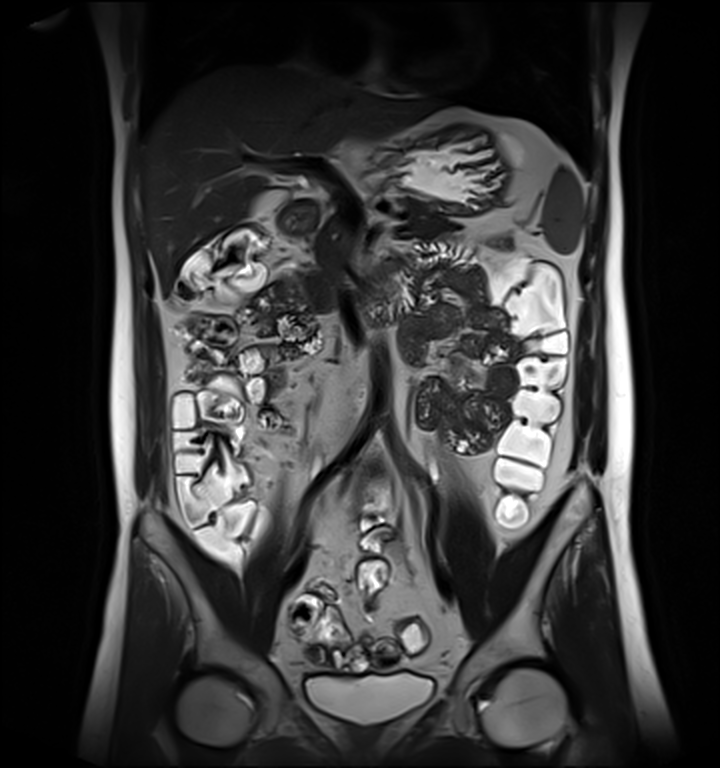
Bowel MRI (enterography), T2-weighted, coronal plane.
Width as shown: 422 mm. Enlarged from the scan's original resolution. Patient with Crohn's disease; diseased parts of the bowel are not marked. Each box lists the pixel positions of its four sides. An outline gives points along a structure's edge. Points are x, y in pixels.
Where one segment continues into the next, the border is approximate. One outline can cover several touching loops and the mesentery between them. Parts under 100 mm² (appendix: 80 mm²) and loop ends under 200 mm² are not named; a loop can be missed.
Stomach, 2 separate parts: outline (294, 198) (305, 198) (299, 204) (299, 225) (306, 232) (313, 230) (305, 237) (290, 237) (282, 233) (274, 221) (278, 210); box left=388, top=122, right=513, bottom=217.
Duodenum, 2 separate parts: box left=300, top=198, right=321, bottom=231; outline (438, 238) (459, 238) (463, 244) (461, 255) (453, 263) (438, 265) (419, 282) (411, 313) (387, 327) (370, 325) (364, 315) (364, 302) (380, 262) (399, 256) (416, 240).
Small intestine, 4 separate parts: outline (280, 274) (295, 280) (325, 338) (319, 353) (294, 359) (285, 366) (287, 383) (271, 398) (289, 422) (289, 433) (268, 431) (258, 425) (256, 406) (248, 405) (248, 392) (233, 375) (218, 371) (206, 377) (197, 391) (190, 391) (194, 386) (184, 377) (190, 360) (174, 331) (192, 312) (231, 312) (246, 296) (257, 294) (270, 278), minus the area inside outline (244, 328) (249, 328) (259, 341) (238, 349) (236, 346); outline (314, 578) (335, 588) (337, 605) (354, 636) (371, 634) (393, 640) (401, 656) (393, 667) (350, 675) (318, 667) (306, 659) (304, 646) (290, 633) (288, 606); box left=352, top=504, right=397, bottom=621; outline (462, 240) (475, 248) (477, 259) (489, 276) (487, 295) (501, 306) (509, 320) (509, 331) (521, 344) (521, 353) (513, 362) (517, 387) (509, 398) (509, 419) (489, 451) (469, 457) (456, 455) (435, 435) (418, 429) (412, 417) (412, 390) (426, 374) (446, 371) (446, 360) (436, 352) (448, 342) (434, 343) (429, 363) (416, 369) (402, 359) (396, 341) (398, 324) (418, 307) (420, 282) (444, 264) (453, 264) (462, 255).
The cecum lies at outline (244, 496) (255, 498) (267, 508) (269, 527) (239, 565) (228, 565) (208, 555) (192, 534) (212, 519) (214, 510).
Ascending colon, 2 separate parts: outline (218, 372) (237, 378) (247, 392) (243, 459) (253, 472) (253, 485) (239, 499) (214, 509) (211, 519) (192, 533) (180, 515) (174, 495) (170, 398) (178, 390) (197, 392) (206, 378); outline (198, 250) (199, 261) (217, 270) (223, 281) (229, 284) (237, 298) (233, 303) (218, 303) (213, 295) (201, 293) (192, 293) (191, 297) (181, 300) (181, 305) (174, 303) (180, 268).
Transverse colon: outline (240, 224) (259, 226) (271, 240) (269, 251) (259, 258) (267, 266) (267, 283) (253, 295) (242, 295) (232, 289) (217, 269) (202, 263) (198, 257) (200, 248) (219, 240).
The descending colon lies at box left=488, top=254, right=569, bottom=529.
The sigmoid colon lies at box left=392, top=614, right=431, bottom=659.